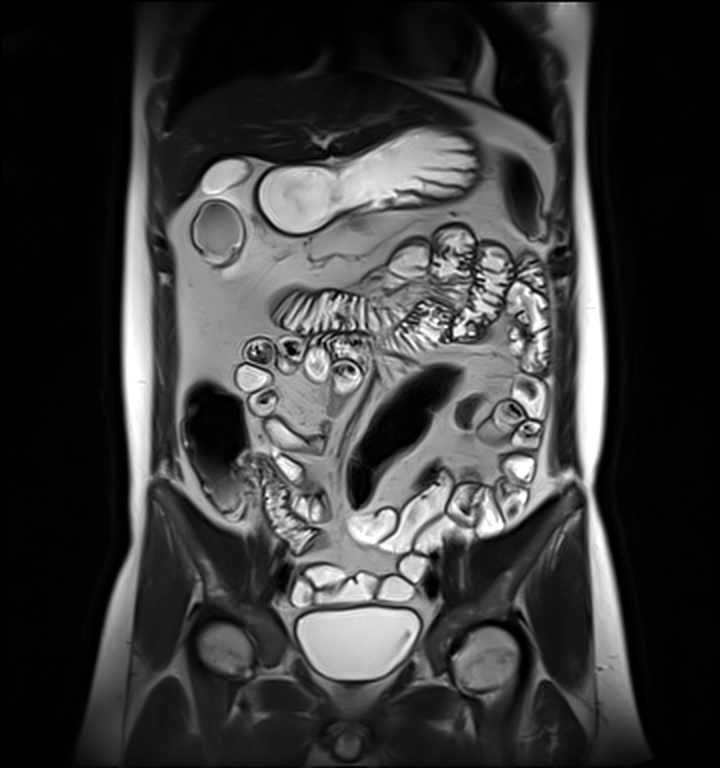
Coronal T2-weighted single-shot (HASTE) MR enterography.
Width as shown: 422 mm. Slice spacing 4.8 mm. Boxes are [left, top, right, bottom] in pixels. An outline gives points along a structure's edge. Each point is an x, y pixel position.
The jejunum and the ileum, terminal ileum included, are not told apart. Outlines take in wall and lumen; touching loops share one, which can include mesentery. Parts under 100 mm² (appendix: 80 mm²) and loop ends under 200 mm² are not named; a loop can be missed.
This slice shows the stomach on both sides of the midline, the small bowel on both sides of the midline, the cecum to the right of the midline, the ascending colon to the right of the midline, the transverse colon on both sides of the midline, the descending colon to the left of the midline and the sigmoid colon.
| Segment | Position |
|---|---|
| stomach | outline 420,124 465,132 477,140 483,152 483,173 463,199 439,207 350,211 321,231 303,237 276,233 256,211 252,190 266,168 298,160 347,158 404,128 |
| small bowel | outline 446,222 465,222 480,240 501,242 514,256 531,250 543,266 551,324 549,401 527,505 497,535 471,543 450,541 433,558 431,567 415,586 415,595 405,603 374,599 367,603 294,607 288,599 290,586 306,564 329,562 348,574 365,570 385,576 396,571 398,558 393,553 360,545 350,537 346,529 348,518 375,512 382,506 399,508 416,493 416,478 432,460 439,460 458,480 462,474 473,472 482,484 493,486 500,477 500,454 512,449 507,443 490,445 476,435 475,429 460,429 454,423 454,408 462,398 474,392 483,394 485,403 475,416 477,424 496,402 510,395 512,384 522,377 518,360 508,347 510,322 502,315 481,341 444,343 415,355 394,351 387,363 379,359 366,361 361,385 347,397 336,395 329,381 314,383 301,371 284,375 271,370 273,387 279,396 275,411 289,427 309,436 319,434 327,426 323,453 287,452 305,466 301,489 315,484 327,492 331,519 317,526 327,538 323,549 303,555 290,553 268,523 256,472 244,465 244,458 236,453 272,451 260,418 248,409 246,394 234,383 234,370 244,361 242,346 246,340 254,336 277,340 286,333 270,321 268,298 284,286 341,288 369,296 368,282 398,242 416,234 429,236, excluding the area inside outline 394,292 395,292 395,297 393,298 393,301 391,302 391,305 386,305 386,298 390,294 393,294 |
| cecum | box [196, 454, 257, 523] |
| ascending colon | outline 200,378 215,380 243,402 251,445 225,459 210,459 196,471 182,449 180,420 184,392 |
| transverse colon | box [190, 198, 245, 269]; outline 502,152 521,154 539,180 539,183 518,191 507,203 498,167 |
| descending colon | box [506, 184, 549, 241] |
| sigmoid colon | outline 432,366 457,370 457,383 449,397 431,412 433,423 421,434 417,445 385,470 371,501 361,509 352,509 346,499 346,468 356,444 374,414 385,408 406,382 |